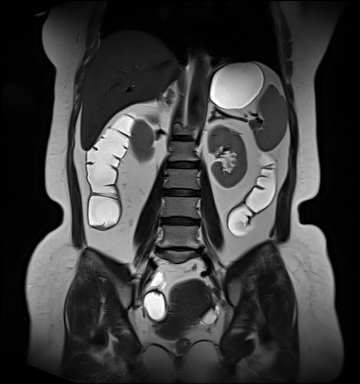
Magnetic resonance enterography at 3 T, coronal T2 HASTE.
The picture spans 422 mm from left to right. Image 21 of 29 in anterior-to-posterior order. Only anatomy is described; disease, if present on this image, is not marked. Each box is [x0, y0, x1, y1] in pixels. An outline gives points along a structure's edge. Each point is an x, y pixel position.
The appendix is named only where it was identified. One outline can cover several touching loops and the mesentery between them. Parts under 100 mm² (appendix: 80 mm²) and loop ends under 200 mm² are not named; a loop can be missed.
The slice passes through the stomach on the left side, the ascending colon on the right side, the descending colon on the left side, the sigmoid colon on the right side and the rectum.
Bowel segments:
- Stomach: box [208, 61, 265, 109]
- Ascending colon: box [85, 113, 135, 230]
- Descending colon: outline 262,152 271,154 276,161 277,185 275,195 270,203 251,217 249,222 252,227 249,232 243,236 232,235 226,228 226,215 252,188 254,178 259,173 261,167 259,155
- Sigmoid colon: box [142, 282, 167, 322]; box [151, 272, 162, 285]
- Rectum: box [171, 338, 189, 353]